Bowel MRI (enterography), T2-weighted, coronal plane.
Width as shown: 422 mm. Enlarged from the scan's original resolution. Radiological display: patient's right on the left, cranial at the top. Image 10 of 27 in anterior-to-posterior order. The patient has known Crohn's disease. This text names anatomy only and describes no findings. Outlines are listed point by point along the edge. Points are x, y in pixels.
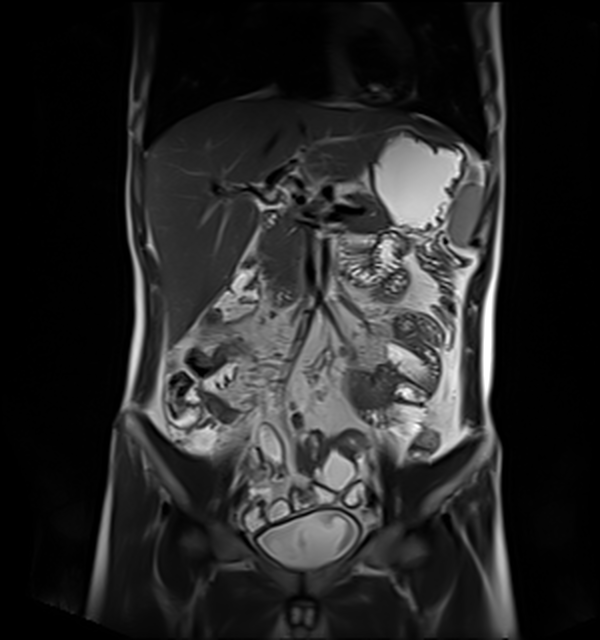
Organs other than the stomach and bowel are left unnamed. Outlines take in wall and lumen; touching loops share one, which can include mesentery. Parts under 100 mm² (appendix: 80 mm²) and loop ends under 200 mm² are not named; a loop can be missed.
{"stomach": "outline 394,128 409,128 430,142 457,144 467,156 463,177 455,188 453,207 437,229 404,233 390,225 384,208 370,187 368,164 382,138", "duodenum": "outline 268,208 277,208 281,217 275,227 264,231 260,229 260,214; outline 284,286 295,290 295,299 287,307 276,309 270,303 270,298 278,288; outline 342,232 375,234 375,243 367,256 369,265 362,267 359,263 348,263 345,266 345,275 334,267 334,246", "small intestine (jejunum and ileum)": "outline 234,338 243,340 245,353 237,358 235,379 215,393 239,412 239,419 231,425 221,426 219,443 213,453 192,455 184,451 168,431 162,401 164,386 174,372 190,371 184,363 184,356 190,348 197,346 211,352 218,344 231,342; outline 262,422 271,424 279,434 287,466 287,475 283,479 264,479 251,490 266,502 285,498 292,486 303,488 310,481 296,469 296,442 300,432 317,428 329,438 346,428 357,428 367,434 371,445 357,468 357,479 341,499 325,507 294,513 252,533 242,523 242,512 248,505 248,488 242,476 246,450 256,443 256,432; outline 384,230 395,230 417,246 410,249 401,262 411,281 403,297 393,303 376,299 371,287 358,287 346,277 348,264 359,264 362,268 370,265 368,256 376,243 376,234; outline 406,310 431,312 443,326 443,349 439,352 441,379 437,391 427,402 421,429 411,441 402,441 387,429 376,433 356,415 346,395 348,370 373,372 378,364 386,361 384,346 394,339 392,318", "ascending colon": "outline 250,258 257,262 259,307 245,321 232,323 219,331 204,329 204,312 210,309 212,300 230,281 232,274", "transverse colon": "outline 418,256 453,272 457,319 451,322 453,343 449,355 444,353 446,328 430,309 432,304 438,303 440,294 428,272 418,265", "descending colon": "outline 442,230 451,238 447,245 460,258 469,262 465,267 454,267 451,263 438,265 414,251 426,240 435,242 436,234", "sigmoid colon": "outline 358,478 369,486 369,497 357,509 348,509 340,500; outline 424,428 437,430 441,443 437,451 429,457 414,459 408,455 406,448"}